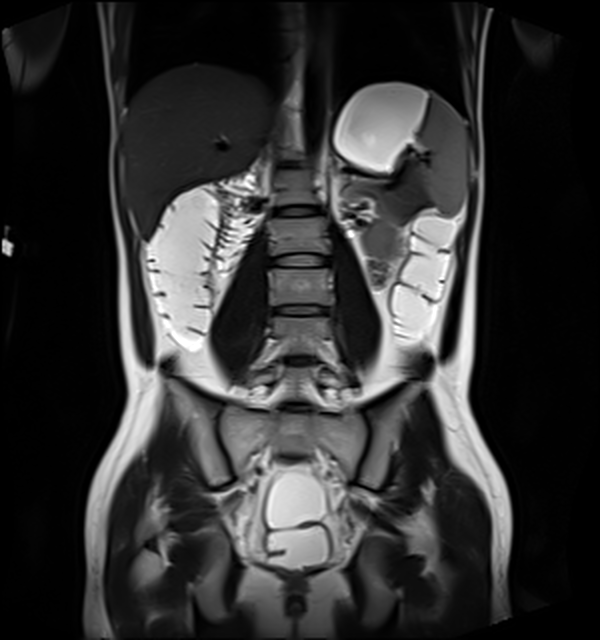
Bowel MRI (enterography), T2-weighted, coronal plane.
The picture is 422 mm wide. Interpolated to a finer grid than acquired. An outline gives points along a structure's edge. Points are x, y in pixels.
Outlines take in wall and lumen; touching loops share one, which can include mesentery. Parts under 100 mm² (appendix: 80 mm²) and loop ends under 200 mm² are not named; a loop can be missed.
Seen on this image: the stomach on the patient's left, the duodenum on the patient's right, the small intestine on the patient's left, the ascending colon on the patient's right, the descending colon on the patient's left, the sigmoid colon and the rectum.
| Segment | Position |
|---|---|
| stomach | outline (376, 80) (413, 82) (431, 94) (429, 111) (417, 136) (417, 147) (403, 156) (399, 169) (389, 177) (370, 177) (348, 165) (332, 151) (328, 139) (340, 104) (356, 88) |
| duodenum | outline (250, 166) (257, 166) (261, 172) (261, 191) (245, 202) (245, 209) (252, 214) (263, 214) (263, 219) (235, 269) (222, 275) (212, 261) (218, 228) (222, 223) (222, 202) (216, 182) |
| small intestine | outline (370, 260) (381, 260) (391, 268) (389, 281) (383, 289) (374, 289) (370, 283) |
| ascending colon | outline (208, 182) (215, 184) (221, 202) (221, 223) (211, 252) (213, 315) (203, 345) (197, 351) (186, 351) (170, 339) (156, 313) (146, 277) (144, 242) (154, 231) (164, 206) (178, 192) |
| descending colon | outline (428, 208) (435, 208) (446, 218) (455, 218) (457, 233) (451, 246) (451, 265) (437, 319) (417, 347) (402, 349) (392, 333) (386, 296) (408, 251) (406, 242) (410, 224) |
| sigmoid colon | outline (294, 468) (309, 470) (325, 486) (327, 513) (302, 511) (277, 497) (266, 495) (266, 488) (276, 474) |
| rectum | outline (264, 496) (277, 498) (302, 512) (325, 514) (323, 521) (333, 536) (333, 555) (325, 565) (303, 573) (288, 573) (266, 561) (262, 549) |